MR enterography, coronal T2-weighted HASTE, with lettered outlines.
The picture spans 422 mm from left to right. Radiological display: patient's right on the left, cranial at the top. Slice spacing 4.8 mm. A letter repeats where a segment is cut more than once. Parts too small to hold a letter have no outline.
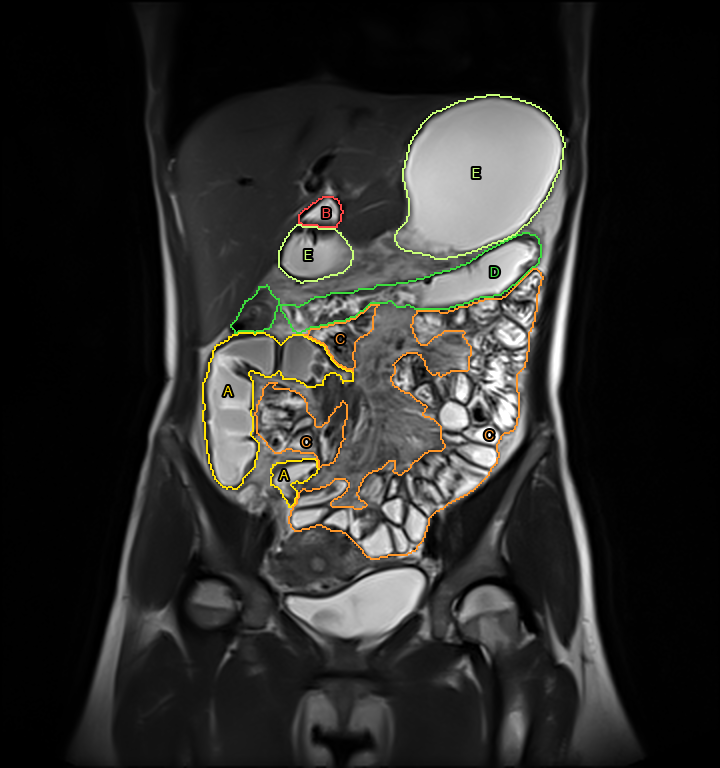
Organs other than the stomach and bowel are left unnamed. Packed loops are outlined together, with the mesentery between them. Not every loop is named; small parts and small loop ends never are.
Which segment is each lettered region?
A: sigmoid colon
B: duodenum
C: small bowel
D: transverse colon
E: stomach